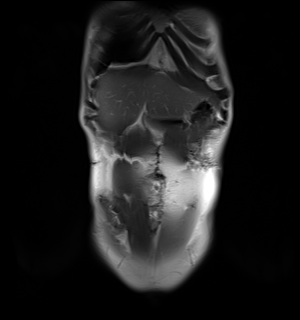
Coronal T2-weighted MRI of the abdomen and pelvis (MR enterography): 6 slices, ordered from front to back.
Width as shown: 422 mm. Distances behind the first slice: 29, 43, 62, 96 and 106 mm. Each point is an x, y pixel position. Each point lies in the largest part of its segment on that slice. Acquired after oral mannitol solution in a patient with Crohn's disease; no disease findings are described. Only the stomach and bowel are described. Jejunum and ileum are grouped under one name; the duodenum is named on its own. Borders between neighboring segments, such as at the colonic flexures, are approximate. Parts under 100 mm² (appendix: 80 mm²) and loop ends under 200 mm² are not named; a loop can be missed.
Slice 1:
Stomach (201, 118), small intestine (154, 215).
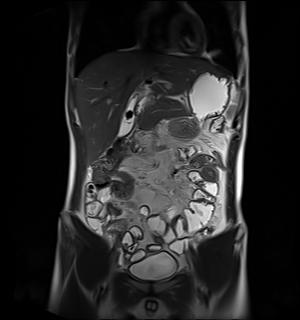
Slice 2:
Stomach (209, 94), duodenum (140, 106), small intestine (210, 189), ascending colon (124, 145), transverse colon (191, 150), descending colon (216, 125), sigmoid colon (178, 247).
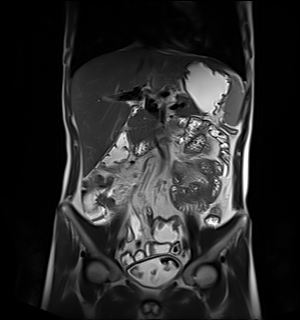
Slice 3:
Stomach (207, 87), duodenum (181, 122), small intestine (216, 182), cecum (85, 183), ascending colon (118, 155), transverse colon (224, 151), descending colon (229, 131), sigmoid colon (213, 219).
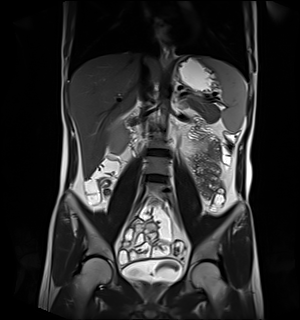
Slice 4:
Stomach (191, 72), duodenum (134, 135), small intestine (168, 238), cecum (91, 188), ascending colon (110, 165), transverse colon (226, 157), descending colon (231, 139), sigmoid colon (178, 247).
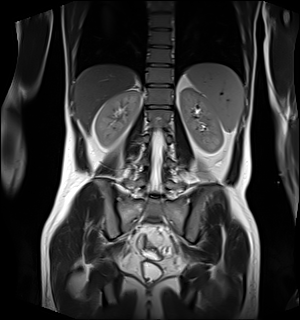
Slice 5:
Sigmoid colon (142, 241), rectum (152, 273).
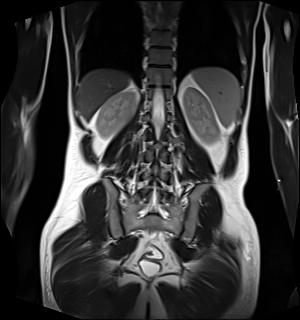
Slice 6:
Rectum (149, 264).
In order along the tract: stomach on slices 1, 2, 3 and 4; duodenum on slices 2, 3 and 4; small intestine on slices 1, 2, 3 and 4; cecum on slices 3 and 4; ascending colon on slices 2, 3 and 4; transverse colon on slices 2, 3 and 4; descending colon on slices 2, 3 and 4; sigmoid colon on slices 2, 3, 4 and 5; rectum on slices 5 and 6.